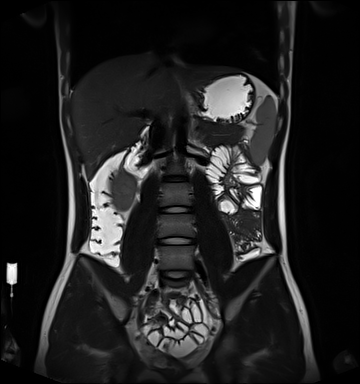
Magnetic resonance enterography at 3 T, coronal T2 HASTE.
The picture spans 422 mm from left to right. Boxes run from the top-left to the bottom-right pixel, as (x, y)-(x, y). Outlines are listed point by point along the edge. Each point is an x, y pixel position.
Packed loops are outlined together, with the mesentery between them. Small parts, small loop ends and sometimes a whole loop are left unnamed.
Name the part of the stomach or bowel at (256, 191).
Small intestine.
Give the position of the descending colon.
Outline (243, 139) (246, 139) (247, 140) (247, 143) (248, 144) (248, 153) (250, 156) (250, 158) (259, 167) (260, 167) (260, 169) (257, 168) (254, 165) (254, 164) (248, 158) (247, 154) (245, 151) (246, 150) (246, 147) (244, 145) (241, 145) (239, 143) (238, 143) (239, 142) (241, 142); outline (256, 246) (260, 247) (260, 252) (257, 255) (254, 254) (250, 250).
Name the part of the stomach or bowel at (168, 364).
Rectum.
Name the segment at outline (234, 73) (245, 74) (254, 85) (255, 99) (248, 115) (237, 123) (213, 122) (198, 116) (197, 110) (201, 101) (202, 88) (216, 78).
Stomach.
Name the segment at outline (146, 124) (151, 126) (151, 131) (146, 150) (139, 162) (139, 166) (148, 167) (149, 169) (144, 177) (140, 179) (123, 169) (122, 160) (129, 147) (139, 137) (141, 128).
Duodenum.
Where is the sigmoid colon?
Outline (172, 292) (180, 293) (181, 295) (179, 297) (170, 297) (168, 295) (167, 304) (166, 305) (162, 302) (161, 299) (162, 297) (165, 297) (169, 293); box (236, 251)-(255, 261).
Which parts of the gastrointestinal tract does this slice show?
Seen on this image: the stomach on the patient's left, the duodenum on the patient's right, the small intestine on both sides of the midline, the cecum on the patient's right, the ascending colon on the patient's right, the descending colon on the patient's left, the sigmoid colon and the rectum.